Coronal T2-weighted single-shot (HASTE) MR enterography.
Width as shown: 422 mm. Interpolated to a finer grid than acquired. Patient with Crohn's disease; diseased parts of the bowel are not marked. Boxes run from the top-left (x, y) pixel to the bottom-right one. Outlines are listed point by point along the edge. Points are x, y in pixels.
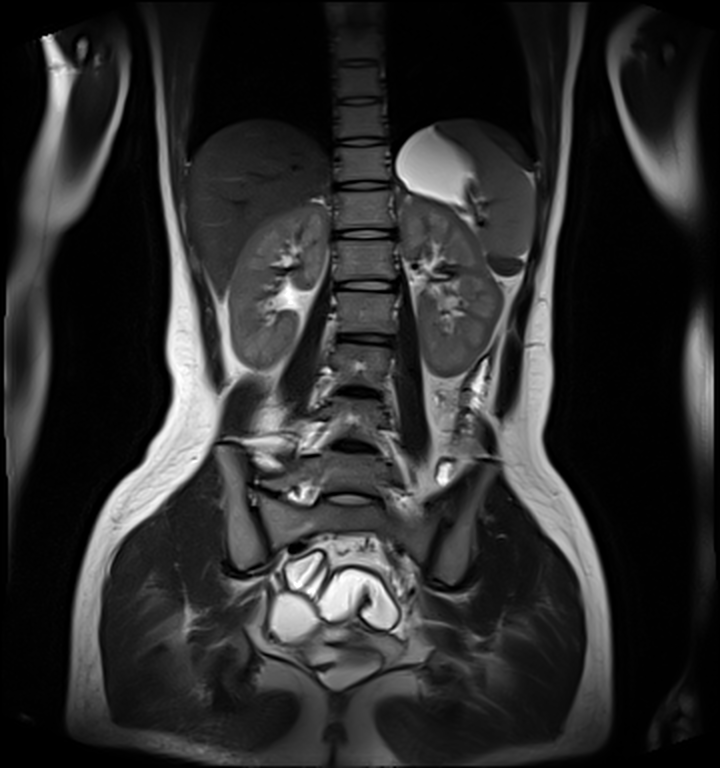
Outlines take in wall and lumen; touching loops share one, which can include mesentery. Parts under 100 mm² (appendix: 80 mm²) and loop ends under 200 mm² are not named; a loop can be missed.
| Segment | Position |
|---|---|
| stomach | box (392, 122) to (481, 213) |
| descending colon | outline 496,336 499,336 499,343 481,398 481,411 475,416 469,437 454,441 460,384 488,351 |
| sigmoid colon | box (282, 548) to (377, 623) |
| rectum | outline 378,576 387,582 401,608 397,629 376,633 363,625 356,625 351,629 361,637 344,639 341,645 377,650 383,654 385,663 369,679 332,693 318,683 308,665 308,642 322,624 343,626 355,618 364,607 |